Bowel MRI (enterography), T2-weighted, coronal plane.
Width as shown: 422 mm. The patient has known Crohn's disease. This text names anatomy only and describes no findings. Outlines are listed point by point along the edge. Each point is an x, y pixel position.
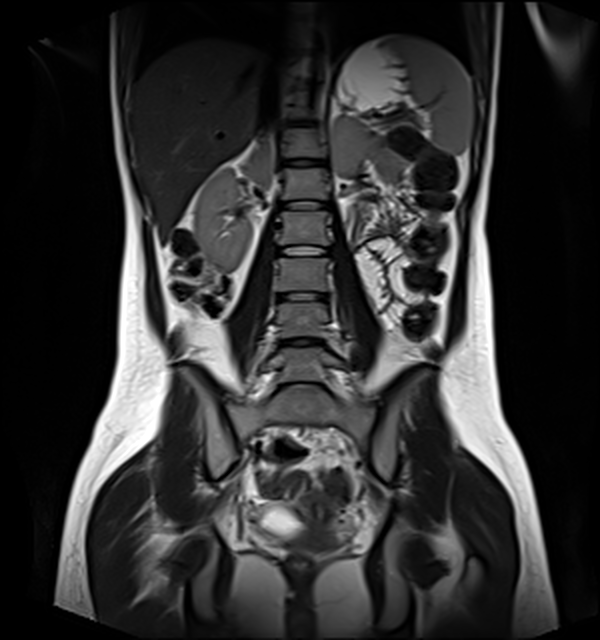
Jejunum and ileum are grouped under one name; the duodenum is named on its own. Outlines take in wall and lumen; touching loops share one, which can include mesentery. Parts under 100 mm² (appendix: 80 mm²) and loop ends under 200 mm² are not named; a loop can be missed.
Seen on this image: the stomach on the left side, the small intestine on both sides, the ascending colon on the right side, the descending colon on the left side, the sigmoid colon and the rectum.
The stomach is seen at outline 374,38 389,38 397,44 409,68 411,103 402,103 379,113 350,113 334,99 334,78 342,60 358,44.
The small intestine lies in 2 separate regions: outline 248,460 255,462 257,491 260,496 267,498 265,505 254,505 242,495 242,464; outline 366,160 375,166 377,177 384,186 403,182 404,170 409,168 411,185 417,188 415,205 423,210 423,223 415,230 411,247 407,250 411,265 401,272 401,281 406,288 423,292 425,301 421,305 406,307 401,323 391,329 374,311 362,285 354,258 342,237 344,212 336,205 340,198 349,196 362,185 362,164.
Ascending colon: outline 180,226 191,228 203,261 223,272 231,282 229,303 219,312 217,319 210,319 201,307 190,309 178,303 170,293 170,254 166,246 172,232.
Descending colon: outline 396,126 415,128 426,142 453,154 459,168 459,181 453,190 453,213 441,216 441,221 449,224 451,230 451,245 441,262 447,281 435,298 437,317 429,335 417,343 402,335 402,318 406,308 421,306 426,301 426,294 406,287 402,272 418,259 412,249 412,238 430,212 416,205 418,188 412,185 412,170 416,164 392,151 386,143 388,132.
The sigmoid colon lies in 3 separate regions: outline 256,470 265,470 268,474 272,470 279,470 282,478 296,470 303,470 309,476 309,485 299,497 272,499 260,495; outline 276,436 289,436 298,448 307,450 307,457 301,461 270,457 266,448; outline 332,466 345,468 349,490 349,501 345,505 338,503 337,495 330,497 318,481 318,472 327,472.
Rectum: outline 290,554 309,556 313,560 313,569 305,577 298,579 294,570 286,563.